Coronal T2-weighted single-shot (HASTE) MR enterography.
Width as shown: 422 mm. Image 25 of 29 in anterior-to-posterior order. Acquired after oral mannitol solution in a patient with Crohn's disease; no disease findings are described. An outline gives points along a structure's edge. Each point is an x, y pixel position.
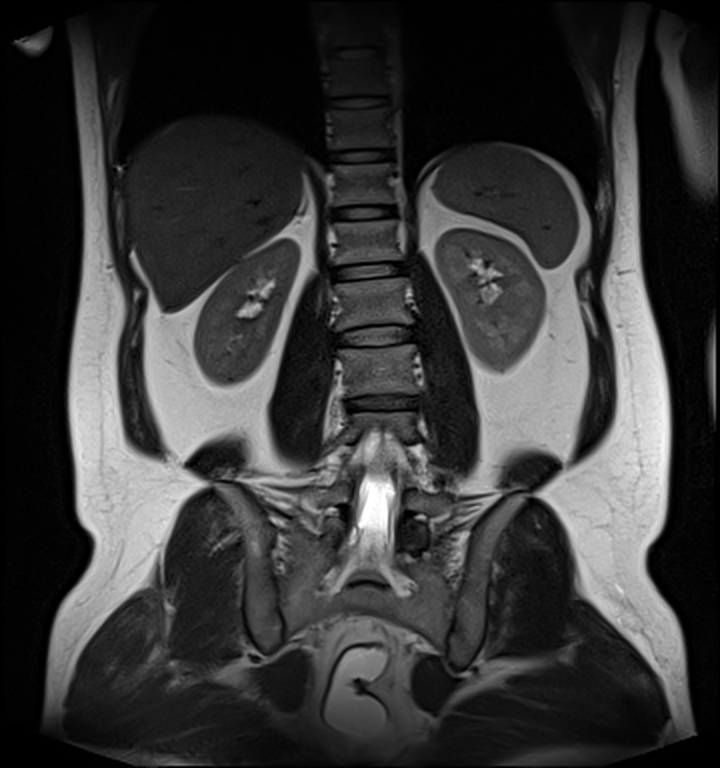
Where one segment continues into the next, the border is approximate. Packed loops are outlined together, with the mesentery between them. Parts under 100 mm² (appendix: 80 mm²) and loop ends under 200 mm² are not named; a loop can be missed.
This slice shows the rectum.
Bowel segments:
- Rectum: outline 362,642 381,642 391,652 385,673 369,686 385,702 391,716 389,733 373,743 348,739 320,719 320,702 334,660 344,648